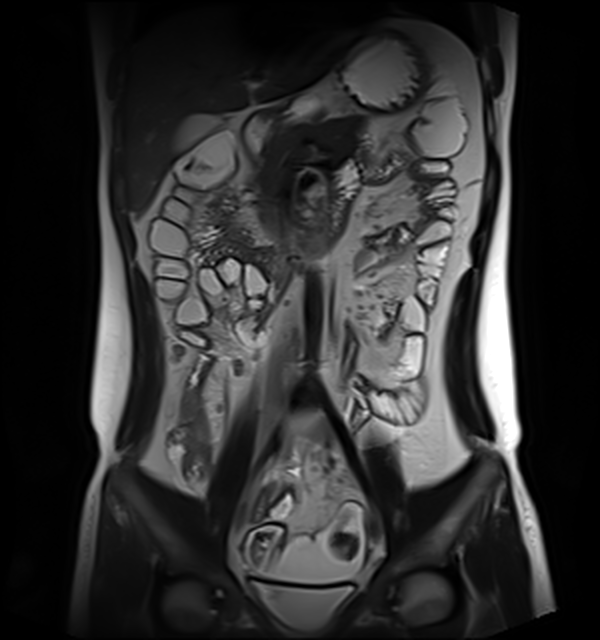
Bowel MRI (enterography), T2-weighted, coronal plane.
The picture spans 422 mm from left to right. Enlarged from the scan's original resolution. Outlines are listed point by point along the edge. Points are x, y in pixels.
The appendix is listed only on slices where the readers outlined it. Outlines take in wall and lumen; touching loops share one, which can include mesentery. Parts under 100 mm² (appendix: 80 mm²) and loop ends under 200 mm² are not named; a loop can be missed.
Stomach, 2 separate parts: outline 308,92 321,94 323,107 305,121 282,123 280,110 294,96; outline 388,30 403,30 419,44 429,58 431,77 427,89 409,109 380,115 354,105 346,97 336,81 334,68 339,68 360,42.
The duodenum appears in 2 parts: outline 258,108 265,108 266,112 275,114 275,127 267,136 267,145 261,150 261,155 252,157 250,150 240,139 240,128 242,122; outline 352,158 357,160 361,187 345,202 345,211 333,239 321,247 296,249 290,243 290,238 311,232 334,211 334,176 340,166.
The small intestine (jejunum and ileum) appears in 4 parts: outline 224,184 233,184 239,194 239,217 247,235 256,246 267,246 281,256 291,274 291,285 273,305 257,311 248,307 241,285 230,285 223,293 207,296 211,304 211,321 199,331 209,336 211,349 207,353 217,356 217,361 201,393 205,421 211,430 211,461 215,464 215,477 209,482 209,493 200,497 176,475 166,457 166,432 182,419 180,402 184,395 184,378 196,363 196,348 191,343 183,344 185,355 177,363 172,361 172,346 184,343 172,331 172,310 184,297 188,277 188,254 192,243 188,210 206,192; outline 270,482 273,482 273,493 267,500 268,504 275,502 288,486 295,488 295,499 289,515 283,519 264,519 250,523 258,496; outline 416,158 451,158 455,164 453,175 459,184 459,215 449,236 451,251 445,260 437,303 427,320 429,357 423,368 427,399 421,419 407,429 372,417 369,427 352,433 344,419 348,374 359,372 376,388 397,388 402,383 402,374 396,371 396,356 404,343 400,326 394,323 383,341 378,341 376,334 390,321 382,313 382,304 388,298 401,300 416,287 416,244 402,249 387,265 368,269 361,277 354,275 354,266 356,254 364,245 366,236 383,232 396,222 407,222 413,228 422,219 418,209 420,198 412,191 414,180 408,175 408,166; outline 360,126 369,126 381,136 381,149 379,151 370,149 365,154 365,159 368,162 385,164 388,150 403,150 405,152 407,163 405,167 400,167 395,172 395,177 391,181 387,183 364,183 362,181 358,160 354,157 354,148 362,141 360,139.
The ascending colon occupies outline 174,186 203,195 187,210 187,225 191,230 187,277 183,297 175,305 170,305 162,303 152,289 152,252 146,243 146,232 148,220 157,218 160,213 162,198 174,195.
Transverse colon: outline 222,128 231,128 237,134 235,177 207,191 190,191 176,185 172,162 198,140.
The descending colon appears in 2 parts: outline 346,322 349,322 359,340 359,349 355,363 347,374 345,383 342,383 342,348 346,341; outline 444,76 451,76 457,84 461,109 469,120 467,143 455,157 418,157 404,143 400,132 416,117 416,110 426,101 430,88.
Sigmoid colon: outline 346,498 363,504 367,512 367,541 371,546 371,555 359,577 347,585 333,589 274,585 252,575 236,551 246,530 262,522 285,524 290,532 315,532 340,511.